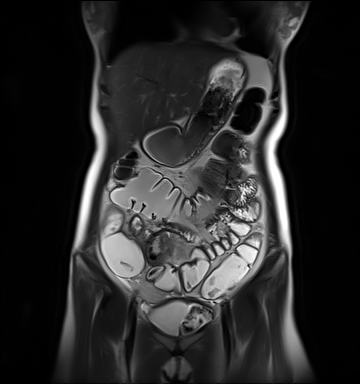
Magnetic resonance enterography at 3 T, coronal T2 HASTE.
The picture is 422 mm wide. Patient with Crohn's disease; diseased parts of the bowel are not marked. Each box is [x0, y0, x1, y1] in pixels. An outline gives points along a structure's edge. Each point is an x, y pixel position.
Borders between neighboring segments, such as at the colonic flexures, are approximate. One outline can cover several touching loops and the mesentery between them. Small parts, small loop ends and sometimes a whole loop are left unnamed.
Stomach: outline 226,55 234,55 245,63 247,81 233,103 230,115 223,126 210,139 200,154 185,164 169,167 150,159 141,149 141,136 152,128 170,123 183,128 190,115 199,104 208,68 215,61.
The small bowel appears in 2 parts: outline 242,172 242,179 248,176 255,177 257,182 255,194 261,202 259,217 251,224 250,232 242,237 237,244 223,254 217,256 210,263 201,282 191,291 177,293 163,291 155,287 146,277 149,266 145,259 144,248 129,233 128,222 131,217 137,214 146,223 173,223 192,231 200,240 209,242 213,238 207,231 205,223 213,216 219,204 224,201 224,194 228,183 231,180 238,180, excluding the area inside outline 178,237 194,246 191,248 188,257 182,258 177,249 176,245; box [239, 144, 249, 163].
The cecum is seen at box [99, 231, 146, 279].
Ascending colon: outline 112,204 123,210 125,217 123,225 117,233 107,235 102,240 99,241 99,233 103,219 107,208.
The transverse colon lies at outline 250,87 262,88 265,91 265,99 261,106 261,117 255,129 250,134 242,136 243,144 238,156 238,164 241,169 240,176 238,179 231,179 227,183 223,194 223,201 218,203 219,199 217,198 211,202 203,201 199,205 194,211 198,219 195,228 191,229 174,221 153,221 139,213 123,209 110,200 107,183 111,168 115,161 129,148 135,148 138,151 139,167 152,168 178,187 186,198 190,195 201,185 204,167 208,160 214,156 210,149 212,139 221,131 231,129 229,123 234,107 241,99 244,92.
The sigmoid colon is seen at outline 253,233 261,235 261,246 257,258 247,274 233,288 214,302 202,298 199,294 199,289 203,279 228,254 232,252 238,244.